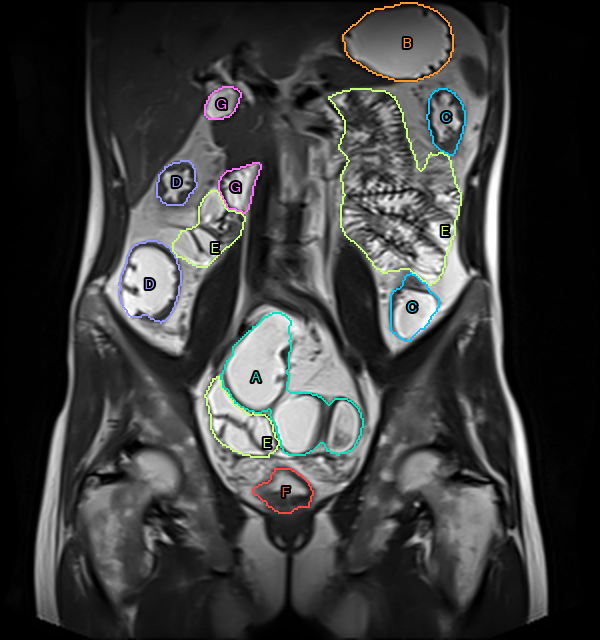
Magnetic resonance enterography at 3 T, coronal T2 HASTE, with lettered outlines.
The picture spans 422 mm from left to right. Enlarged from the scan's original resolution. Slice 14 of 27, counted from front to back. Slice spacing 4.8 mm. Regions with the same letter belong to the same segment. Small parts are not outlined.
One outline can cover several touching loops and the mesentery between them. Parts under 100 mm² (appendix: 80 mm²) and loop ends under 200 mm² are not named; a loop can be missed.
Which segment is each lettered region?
A: sigmoid colon
B: stomach
C: descending colon
D: ascending colon
E: small intestine
F: rectum
G: duodenum